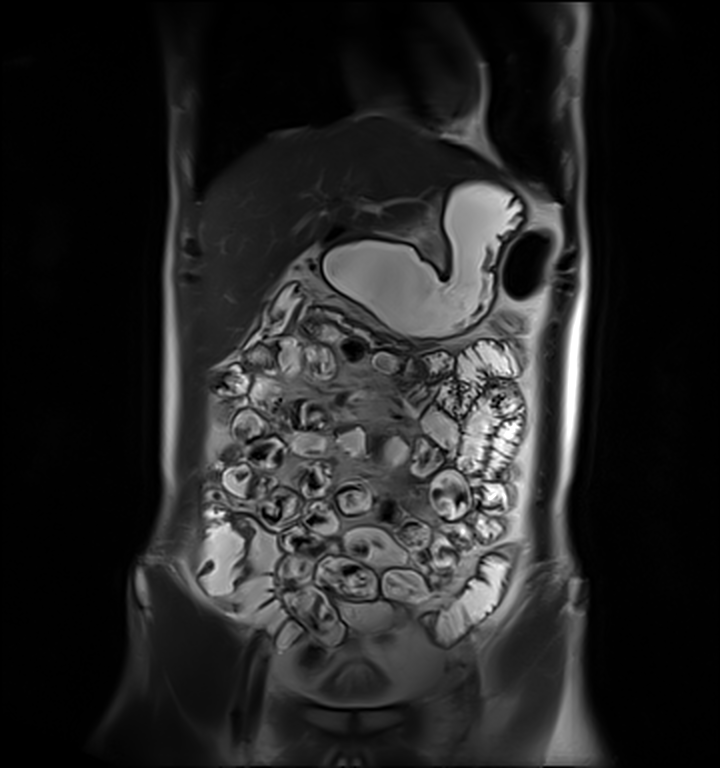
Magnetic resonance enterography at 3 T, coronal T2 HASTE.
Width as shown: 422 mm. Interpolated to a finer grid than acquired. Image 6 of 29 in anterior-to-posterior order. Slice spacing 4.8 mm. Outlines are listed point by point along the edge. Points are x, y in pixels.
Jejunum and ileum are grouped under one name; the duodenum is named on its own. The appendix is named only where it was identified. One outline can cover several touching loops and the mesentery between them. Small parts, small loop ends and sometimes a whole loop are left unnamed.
Stomach: outline 462,178 497,178 517,190 527,204 527,221 505,244 497,264 495,303 471,331 441,341 404,339 322,281 318,273 322,228 332,216 349,220 362,234 411,242 441,270 446,263 446,246 440,233 442,198.
The small intestine lies at outline 502,312 513,312 525,322 525,329 517,336 525,354 517,385 527,406 525,435 513,458 513,507 505,516 507,529 503,537 493,543 478,543 462,553 451,579 414,607 409,619 391,630 387,643 376,643 371,635 362,635 355,645 336,649 323,667 313,671 300,667 298,654 314,639 311,629 293,647 278,651 263,631 244,623 232,609 240,603 238,590 250,570 246,559 248,540 230,519 228,498 210,479 218,454 236,443 232,432 214,415 214,382 218,374 238,359 246,340 275,340 288,332 299,332 310,340 329,344 348,360 359,360 380,348 408,358 418,355 418,346 457,352 478,338 495,338 492,322, not counting the area inside outline 340,356 348,362 365,360 376,372 389,376 399,405 419,431 411,437 403,433 370,435 359,423 340,423 325,407 307,397 286,399 286,380 305,374 312,382 329,382 338,373, outline 330,448 337,448 356,460 379,458 392,468 403,470 407,476 403,499 380,499 361,483 336,487 334,464 324,457, outline 286,456 295,456 305,462 293,485 282,483 276,477 276,470, outline 422,504 425,504 433,512 433,515 439,522 437,525 432,525 419,517 414,517 414,514 and outline 372,510 375,510 377,519 383,525 364,523 363,525 352,525 347,529 342,529 342,520 344,518 357,518.
The cecum lies at outline 200,516 229,518 247,540 245,573 225,599 206,597 188,567 188,552 198,537.
Ascending colon: outline 208,490 217,490 227,498 231,508 229,517 200,515.
Transverse colon, 2 separate parts: outline 288,280 299,280 320,304 341,308 374,332 385,332 415,342 419,348 417,355 408,357 392,353 340,331 329,321 313,319 306,319 279,337 248,339 258,325 262,308; outline 532,228 551,230 555,245 545,266 543,287 533,297 516,301 510,299 502,287 502,264 508,246.
The descending colon occupies outline 508,542 519,546 519,555 507,593 491,615 474,625 472,618 468,617 470,614 460,613 458,609 466,603 458,599 462,597 458,590 474,573 476,562 484,552.
Sigmoid colon: outline 456,592 461,596 457,599 465,602 457,606 459,613 469,614 467,617 475,627 459,643 442,649 430,643 418,625 418,616 447,604.